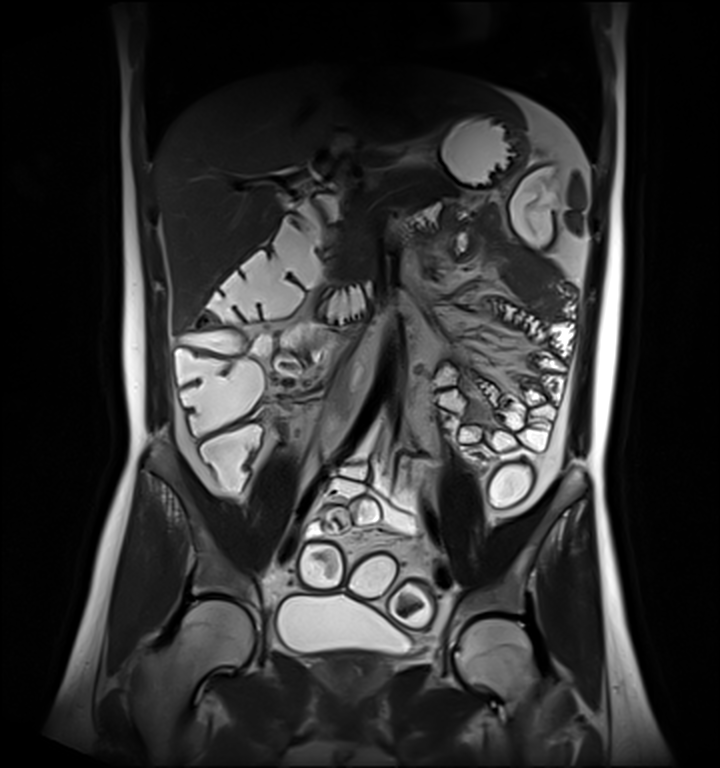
MR enterography, coronal T2-weighted HASTE.
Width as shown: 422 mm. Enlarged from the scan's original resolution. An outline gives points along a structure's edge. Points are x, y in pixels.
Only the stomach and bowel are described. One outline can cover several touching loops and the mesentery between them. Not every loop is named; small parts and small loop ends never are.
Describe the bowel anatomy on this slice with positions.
Seen on this image: the stomach on the patient's left, the duodenum, the small bowel on both sides of the midline, the cecum on the patient's right, the ascending colon on the patient's right, the transverse colon on the patient's right, the descending colon on the patient's left and the sigmoid colon on both sides of the midline.
The stomach is seen at outline (508, 108) (517, 108) (525, 118) (527, 155) (523, 165) (491, 189) (458, 185) (438, 163) (436, 146) (440, 136) (460, 116) (503, 114).
Duodenum, 3 separate parts: outline (364, 278) (375, 282) (377, 292) (373, 313) (365, 321) (338, 327) (314, 317) (314, 302) (324, 284) (347, 284); outline (328, 182) (337, 182) (341, 188) (343, 217) (337, 223) (326, 221) (324, 208) (316, 199) (316, 186); outline (434, 202) (443, 204) (443, 209) (437, 216) (435, 231) (417, 239) (408, 239) (404, 235) (404, 218) (408, 214) (421, 212).
Small bowel, 3 separate parts: outline (322, 324) (339, 330) (339, 333) (337, 345) (319, 383) (311, 393) (298, 395) (288, 399) (285, 405) (278, 405) (270, 381) (268, 358) (276, 348) (305, 354) (308, 348) (321, 344) (326, 333); outline (364, 440) (371, 442) (373, 457) (381, 460) (393, 476) (395, 489) (405, 490) (415, 498) (419, 531) (406, 537) (372, 525) (352, 527) (329, 537) (304, 539) (304, 526) (314, 513) (330, 468); outline (472, 198) (495, 202) (507, 235) (528, 250) (557, 262) (579, 290) (575, 349) (549, 447) (529, 457) (494, 459) (487, 467) (464, 461) (442, 437) (432, 401) (432, 372) (440, 360) (449, 358) (511, 390) (512, 378) (526, 371) (526, 356) (534, 346) (521, 333) (474, 309) (474, 302) (484, 294) (503, 294) (508, 298) (512, 294) (498, 277) (496, 266) (483, 255) (456, 261) (448, 251) (450, 236) (438, 229) (438, 216) (444, 209) (440, 202) (467, 202), minus the area inside outline (470, 390) (479, 392) (483, 401) (487, 404) (489, 408) (489, 415) (487, 416) (489, 423) (478, 421) (478, 416) (482, 415) (482, 410) (470, 397) (468, 393).
The cecum is seen at outline (248, 420) (261, 422) (265, 437) (251, 464) (247, 485) (241, 493) (232, 495) (218, 487) (210, 470) (200, 461) (186, 428) (199, 428) (211, 436) (235, 430).
The ascending colon lies at outline (256, 250) (270, 276) (293, 282) (303, 288) (303, 293) (287, 317) (241, 326) (247, 351) (265, 368) (267, 389) (257, 411) (247, 421) (235, 429) (210, 435) (199, 427) (186, 427) (174, 387) (172, 348) (176, 336) (200, 313) (208, 296).
The transverse colon appears in 2 parts: outline (294, 320) (321, 322) (325, 332) (321, 343) (308, 347) (305, 353) (276, 347) (269, 355) (256, 357) (248, 351) (250, 340) (258, 332) (275, 332); outline (302, 198) (313, 202) (327, 226) (325, 245) (313, 250) (321, 262) (323, 277) (309, 291) (289, 279) (270, 275) (258, 255) (260, 248) (268, 247) (278, 220).
The descending colon lies in 2 separate regions: outline (516, 458) (527, 458) (535, 466) (535, 485) (519, 505) (494, 509) (486, 499) (488, 476) (500, 462); outline (538, 152) (557, 160) (561, 168) (557, 237) (547, 251) (528, 249) (510, 231) (506, 219) (508, 194).
The sigmoid colon occupies outline (310, 538) (337, 542) (348, 570) (368, 552) (391, 552) (399, 562) (396, 584) (408, 576) (421, 576) (439, 596) (433, 627) (429, 631) (410, 631) (398, 625) (386, 613) (387, 593) (375, 601) (360, 601) (345, 591) (316, 593) (302, 589) (294, 566) (302, 544).